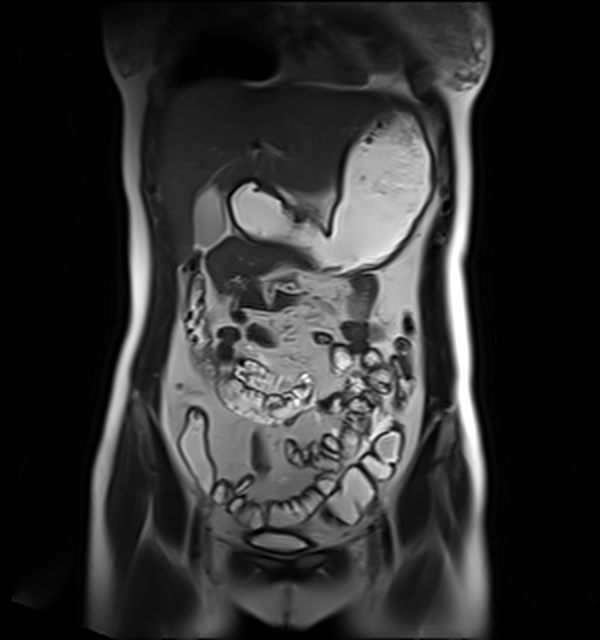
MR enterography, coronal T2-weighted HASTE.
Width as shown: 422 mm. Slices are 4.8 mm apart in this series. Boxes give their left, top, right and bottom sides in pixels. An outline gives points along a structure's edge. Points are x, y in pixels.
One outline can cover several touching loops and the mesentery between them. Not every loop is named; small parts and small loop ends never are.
The stomach is seen at outline (396, 100) (409, 102) (423, 118) (433, 150) (435, 185) (433, 197) (413, 235) (393, 261) (377, 269) (345, 275) (318, 271) (291, 247) (271, 241) (252, 241) (234, 227) (228, 215) (226, 196) (238, 182) (255, 178) (281, 194) (300, 218) (327, 228) (336, 201) (338, 168) (346, 146).
The small bowel appears in 4 parts: outline (360, 272) (373, 274) (379, 282) (379, 291) (367, 321) (383, 328) (385, 337) (371, 345) (381, 352) (384, 360) (389, 360) (392, 354) (409, 358) (411, 373) (399, 378) (395, 395) (388, 395) (381, 407) (377, 403) (371, 406) (373, 419) (357, 455) (343, 462) (335, 489) (309, 519) (293, 527) (262, 527) (252, 531) (214, 503) (198, 487) (186, 467) (176, 445) (184, 427) (186, 410) (190, 406) (199, 406) (209, 418) (207, 445) (217, 479) (223, 478) (235, 484) (246, 474) (253, 474) (255, 479) (245, 490) (245, 495) (258, 504) (297, 496) (314, 481) (316, 470) (313, 467) (296, 467) (286, 459) (284, 440) (293, 438) (300, 448) (305, 448) (332, 428) (339, 428) (342, 414) (316, 415) (316, 410) (310, 409) (298, 415) (291, 425) (260, 425) (236, 415) (216, 393) (218, 354) (212, 345) (212, 336) (213, 343) (217, 344) (216, 332) (222, 326) (233, 326) (241, 332) (235, 344) (236, 356) (243, 354) (257, 358) (274, 374) (283, 376) (288, 386) (302, 372) (307, 372) (313, 378) (313, 391) (320, 398) (341, 392) (346, 378) (332, 371) (328, 346) (316, 343) (312, 334) (318, 330) (329, 332) (336, 342) (346, 343) (340, 324) (354, 317) (348, 309) (348, 298) (352, 293) (350, 280), not counting the area inside outline (224, 366) (229, 366) (229, 369) (228, 369) (227, 371) (224, 371) (223, 373) (222, 373) (222, 368) (223, 368); box left=204, top=236, right=311, bottom=323; box left=244, top=322, right=275, bottom=349; box left=252, top=436, right=269, bottom=473.
Transverse colon, 4 separate parts: outline (194, 250) (201, 250) (203, 254) (199, 268) (203, 270) (203, 315) (209, 324) (211, 345) (217, 354) (217, 377) (204, 375) (194, 367) (190, 342) (186, 339) (184, 329) (186, 290) (192, 278) (182, 277) (182, 266); outline (374, 404) (380, 408) (383, 406) (383, 409) (393, 419) (383, 431) (371, 438) (369, 447) (358, 453) (364, 438) (370, 431) (370, 422) (374, 419) (372, 413); outline (402, 376) (407, 376) (409, 378) (409, 381) (411, 382) (411, 393) (405, 399) (402, 399) (397, 405) (394, 405) (394, 398) (396, 397) (396, 392) (400, 385) (400, 378); outline (404, 312) (411, 312) (417, 324) (417, 335) (405, 336) (409, 340) (407, 357) (402, 357) (396, 349) (396, 338) (406, 335) (402, 321).
The sigmoid colon is seen at outline (392, 420) (399, 422) (405, 432) (405, 445) (395, 473) (387, 481) (377, 484) (377, 499) (359, 523) (328, 523) (320, 515) (324, 500) (338, 487) (346, 468) (370, 449) (372, 440) (387, 430).